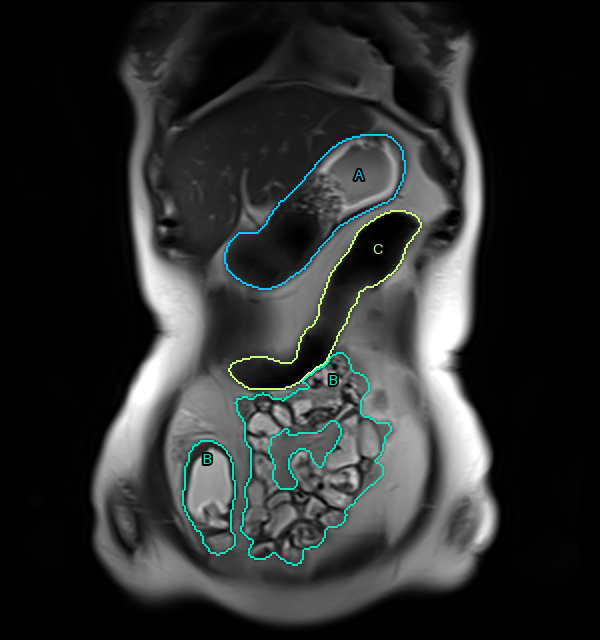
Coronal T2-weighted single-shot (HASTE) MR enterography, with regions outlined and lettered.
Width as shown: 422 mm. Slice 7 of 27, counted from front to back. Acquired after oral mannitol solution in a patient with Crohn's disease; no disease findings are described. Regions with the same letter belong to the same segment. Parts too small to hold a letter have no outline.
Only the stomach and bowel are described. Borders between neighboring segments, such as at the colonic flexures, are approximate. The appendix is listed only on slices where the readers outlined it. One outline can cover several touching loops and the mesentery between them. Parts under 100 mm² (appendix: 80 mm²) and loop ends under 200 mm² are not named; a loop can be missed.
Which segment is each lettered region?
A: stomach
B: small intestine
C: transverse colon